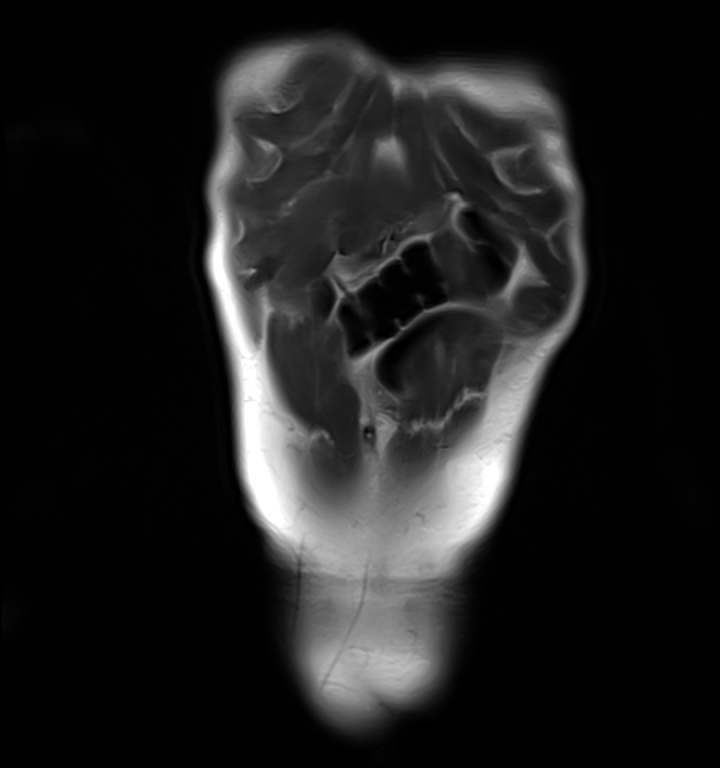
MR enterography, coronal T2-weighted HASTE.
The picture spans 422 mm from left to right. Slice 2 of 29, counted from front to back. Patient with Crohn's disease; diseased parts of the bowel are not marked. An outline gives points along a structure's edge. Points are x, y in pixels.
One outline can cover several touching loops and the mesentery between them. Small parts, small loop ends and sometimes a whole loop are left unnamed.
This slice shows the stomach, the transverse colon on both sides of the midline and the sigmoid colon.
The stomach lies at outline 446,198 455,198 455,201 447,212 447,219 433,231 404,235 379,259 365,267 344,269 338,263 342,256 371,246 398,218.
The transverse colon occupies outline 468,206 483,212 517,246 517,263 507,285 481,299 456,299 424,309 391,341 372,347 361,357 350,357 336,308 325,319 316,315 312,307 314,286 329,282 337,304 355,294 388,262 399,258 410,242 431,240 442,232 453,232 465,240 458,214.
The sigmoid colon lies at outline 438,308 469,308 495,327 474,327 456,333 421,360 403,387 397,391 384,389 378,375 384,350 412,322.